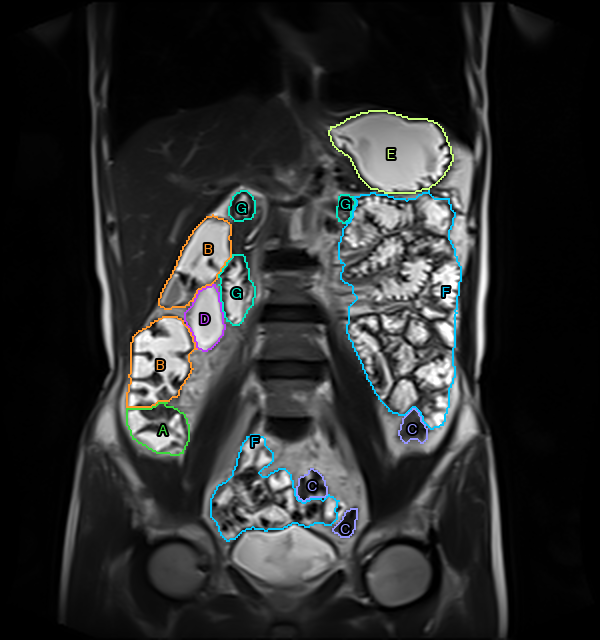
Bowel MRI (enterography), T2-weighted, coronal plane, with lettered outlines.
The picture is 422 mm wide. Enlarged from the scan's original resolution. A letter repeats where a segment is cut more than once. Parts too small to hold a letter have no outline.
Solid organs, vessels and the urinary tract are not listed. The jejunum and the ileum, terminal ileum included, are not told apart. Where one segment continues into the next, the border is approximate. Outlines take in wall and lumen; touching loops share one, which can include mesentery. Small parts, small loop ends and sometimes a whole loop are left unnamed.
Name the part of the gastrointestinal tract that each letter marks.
A: cecum
B: ascending colon
C: sigmoid colon
D: transverse colon
E: stomach
F: small intestine (jejunum and ileum)
G: duodenum